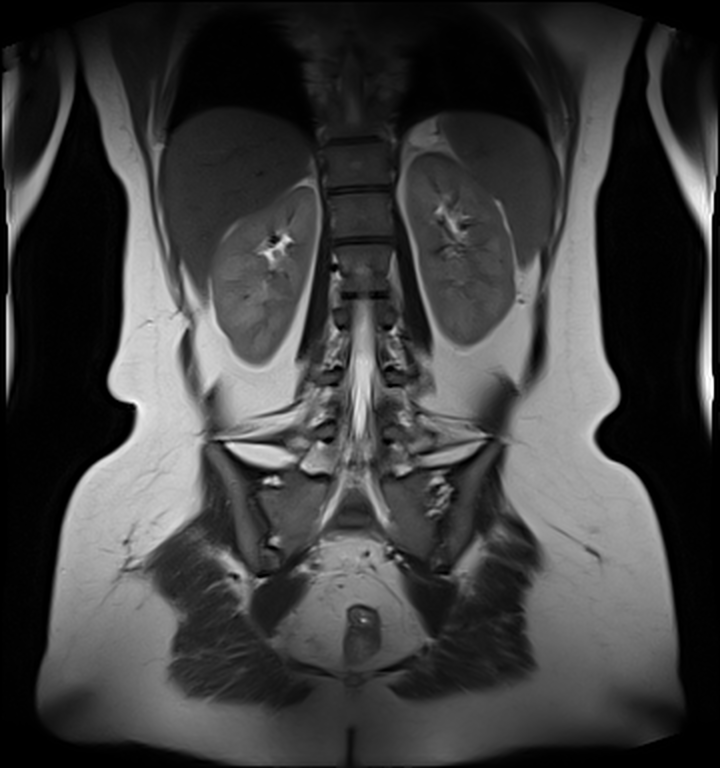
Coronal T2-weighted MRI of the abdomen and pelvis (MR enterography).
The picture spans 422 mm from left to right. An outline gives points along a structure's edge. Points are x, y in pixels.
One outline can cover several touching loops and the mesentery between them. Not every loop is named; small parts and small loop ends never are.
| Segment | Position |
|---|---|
| stomach | outline 432,116 437,118 445,134 445,141 437,151 412,145 408,139 408,132 414,126 |
| rectum | outline 354,604 377,610 381,620 381,645 377,653 364,657 361,663 346,665 342,638 348,627 346,612 |